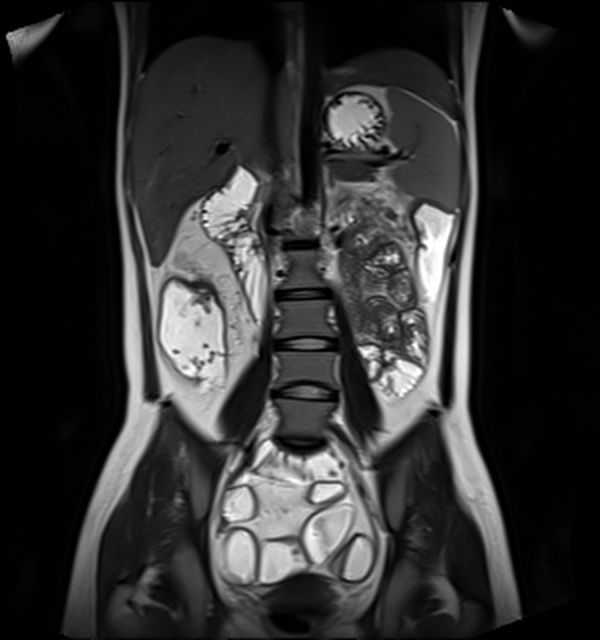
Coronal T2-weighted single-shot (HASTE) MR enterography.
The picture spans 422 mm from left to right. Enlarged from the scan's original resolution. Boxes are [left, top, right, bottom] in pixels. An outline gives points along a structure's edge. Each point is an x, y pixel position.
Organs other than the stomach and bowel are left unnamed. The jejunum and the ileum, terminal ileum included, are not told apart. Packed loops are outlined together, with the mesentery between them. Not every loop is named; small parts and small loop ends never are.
Stomach and bowel:
- Stomach: box [322, 90, 387, 151]
- Duodenum: outline 236,164 247,166 259,180 259,193 251,210 251,227 263,238 269,291 255,317 248,311 226,252 206,237 198,217 202,200 226,181
- Small intestine: outline 334,504 347,504 355,513 343,541 323,563 312,563 277,583 260,581 255,585 240,585 220,573 216,565 216,550 224,530 247,528 253,532 258,544 268,538 297,538 302,524 314,510; outline 264,440 271,440 280,450 296,456 331,450 343,462 343,483 347,493 331,503 310,505 304,499 305,485 256,475 249,484 257,498 255,517 233,523 226,521 220,511 222,494 238,476 252,469 256,452; box [336, 194, 429, 399]
- Ascending colon: box [156, 276, 227, 391]
- Descending colon: box [410, 198, 455, 297]
- Sigmoid colon: box [332, 534, 377, 583]